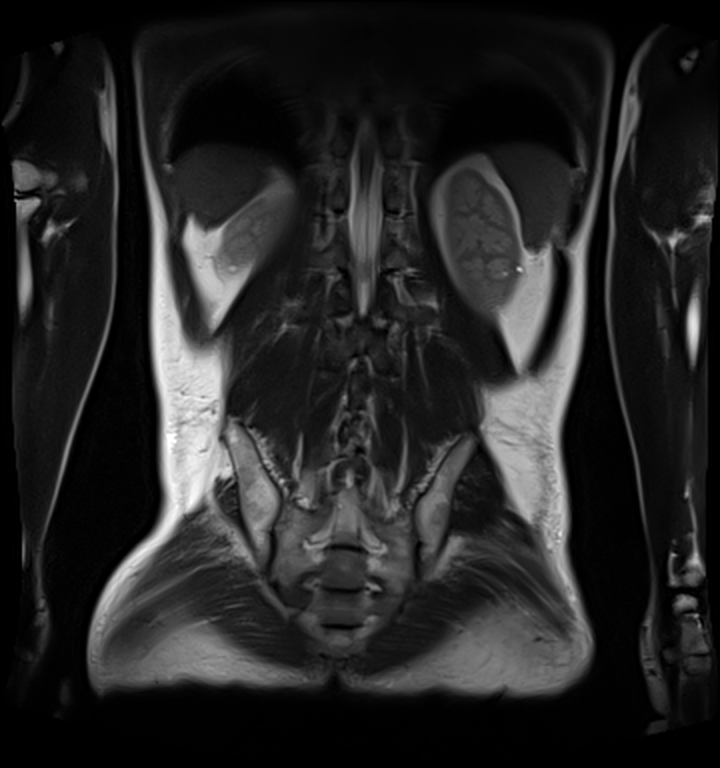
Bowel MRI (enterography), T2-weighted, coronal plane.
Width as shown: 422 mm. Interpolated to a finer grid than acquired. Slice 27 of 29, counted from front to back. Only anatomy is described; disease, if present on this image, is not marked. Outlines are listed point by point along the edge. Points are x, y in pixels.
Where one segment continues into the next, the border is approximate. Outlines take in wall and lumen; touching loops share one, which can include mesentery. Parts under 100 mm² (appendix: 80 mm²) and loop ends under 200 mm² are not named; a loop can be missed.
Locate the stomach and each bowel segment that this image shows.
No stomach, small bowel, colon or rectum is identified on this slice.